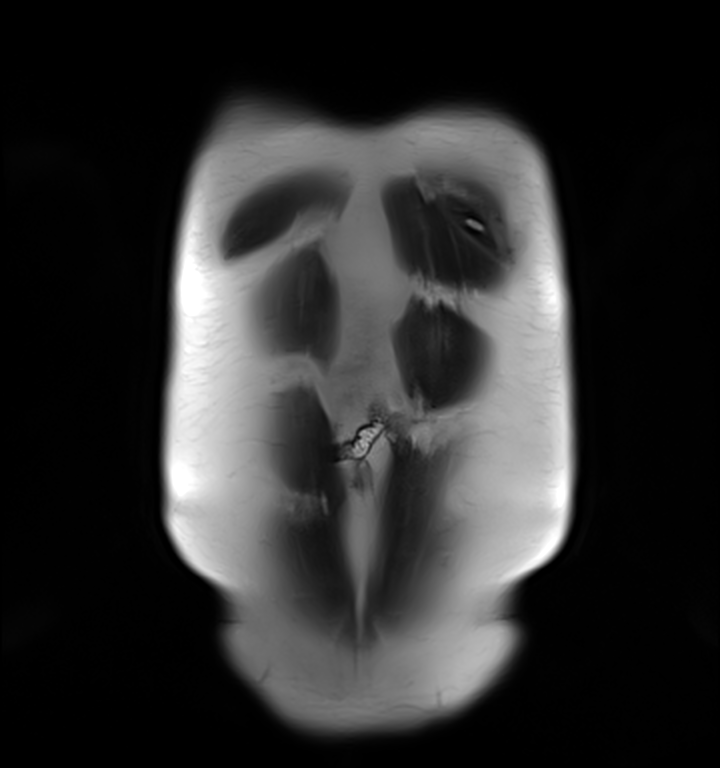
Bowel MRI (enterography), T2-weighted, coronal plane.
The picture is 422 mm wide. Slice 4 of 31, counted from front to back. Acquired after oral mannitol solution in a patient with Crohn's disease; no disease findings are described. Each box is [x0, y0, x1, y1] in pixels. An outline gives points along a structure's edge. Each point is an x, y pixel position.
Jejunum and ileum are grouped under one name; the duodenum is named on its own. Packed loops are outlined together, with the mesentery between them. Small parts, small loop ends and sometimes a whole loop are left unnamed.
Seen on this image: the small intestine (jejunum and ileum).
The small intestine (jejunum and ileum) is seen at outline 372,412 389,418 399,432 399,439 392,443 380,437 361,463 346,459 342,455 342,444 370,419.